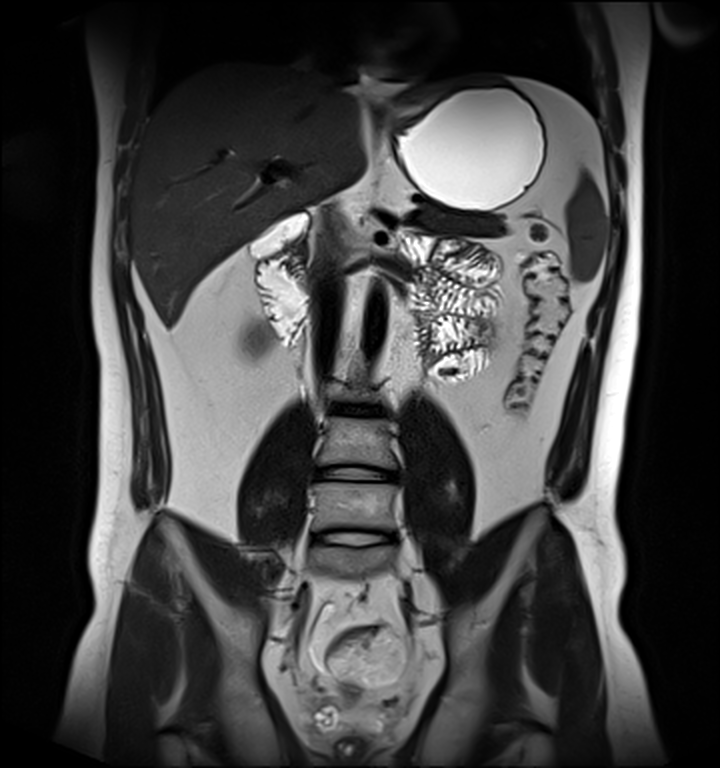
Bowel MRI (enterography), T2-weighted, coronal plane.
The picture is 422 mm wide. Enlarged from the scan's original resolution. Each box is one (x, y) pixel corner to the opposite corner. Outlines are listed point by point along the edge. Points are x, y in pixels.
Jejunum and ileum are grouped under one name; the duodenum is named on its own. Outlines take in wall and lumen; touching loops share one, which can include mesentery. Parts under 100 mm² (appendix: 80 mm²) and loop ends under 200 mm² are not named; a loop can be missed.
The slice passes through the stomach to the left of the midline, the duodenum on both sides of the midline, the small intestine to the left of the midline, the descending colon to the left of the midline, the sigmoid colon and the rectum.
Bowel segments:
- Stomach: box (390, 80) to (547, 211)
- Duodenum: box (246, 208) to (313, 351); box (400, 228) to (435, 267)
- Small intestine: box (404, 236) to (503, 385)
- Descending colon: outline 518,248 522,252 537,248 559,254 561,273 569,280 573,308 573,315 545,364 545,375 529,413 523,417 510,415 502,405 502,390 522,351 522,324 528,317 528,298 522,293 516,273
- Sigmoid colon: box (308, 600) to (407, 687)
- Rectum: box (334, 734) to (369, 763); box (340, 682) to (361, 705)